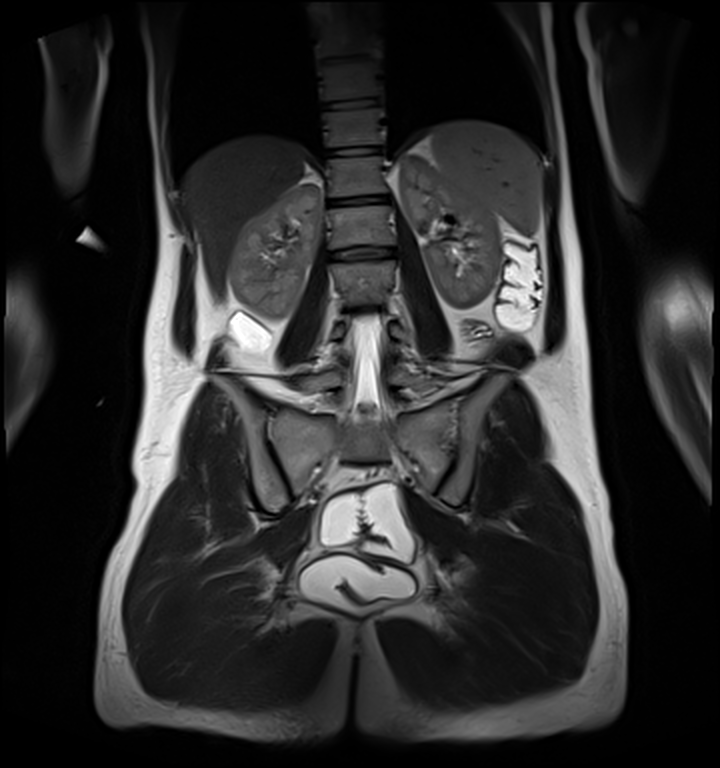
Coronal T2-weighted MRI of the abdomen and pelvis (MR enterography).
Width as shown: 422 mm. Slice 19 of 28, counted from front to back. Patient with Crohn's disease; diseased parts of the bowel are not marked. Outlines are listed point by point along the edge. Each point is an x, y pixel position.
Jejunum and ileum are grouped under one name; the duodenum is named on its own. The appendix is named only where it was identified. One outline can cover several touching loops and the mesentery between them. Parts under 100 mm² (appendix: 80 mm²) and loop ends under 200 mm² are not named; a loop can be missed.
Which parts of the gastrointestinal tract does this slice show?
This slice shows the jejunum/ileum to the left of the midline, the ascending colon to the right of the midline, the descending colon to the left of the midline, the sigmoid colon and the rectum.
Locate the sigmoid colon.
Outline 370,482 393,482 403,490 403,519 417,536 415,555 400,557 369,529 345,547 324,547 318,543 318,516 324,502 346,488 365,486 365,492.
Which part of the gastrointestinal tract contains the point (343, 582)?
Rectum.
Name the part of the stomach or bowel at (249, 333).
Ascending colon.
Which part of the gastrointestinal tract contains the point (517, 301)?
Descending colon.
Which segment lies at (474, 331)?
Jejunum/ileum.